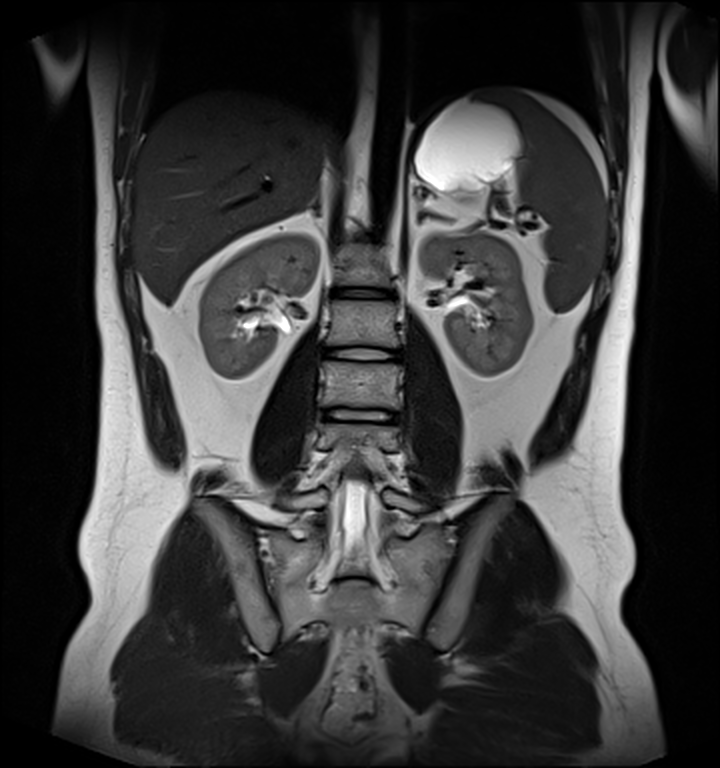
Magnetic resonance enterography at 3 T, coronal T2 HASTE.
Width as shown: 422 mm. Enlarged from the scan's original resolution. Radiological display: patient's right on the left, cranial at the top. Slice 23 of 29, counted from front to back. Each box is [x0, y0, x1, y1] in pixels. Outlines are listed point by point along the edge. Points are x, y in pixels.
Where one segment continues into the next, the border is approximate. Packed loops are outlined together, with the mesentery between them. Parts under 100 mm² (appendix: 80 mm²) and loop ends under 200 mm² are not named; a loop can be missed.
Bowel segments:
- Stomach: box [410, 96, 521, 195]
- Rectum: box [318, 654, 381, 749]